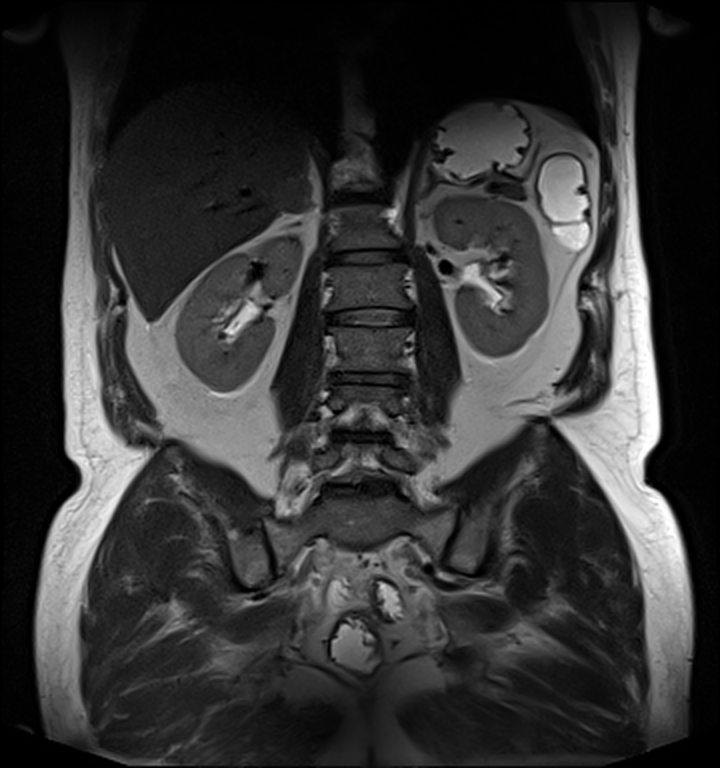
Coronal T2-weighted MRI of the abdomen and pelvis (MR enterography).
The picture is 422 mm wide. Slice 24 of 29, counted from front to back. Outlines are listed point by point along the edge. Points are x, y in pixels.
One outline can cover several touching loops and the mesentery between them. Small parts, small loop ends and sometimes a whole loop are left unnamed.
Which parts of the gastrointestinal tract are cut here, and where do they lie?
Seen on this image: the stomach to the left of the midline, the transverse colon to the left of the midline, the descending colon to the left of the midline, the sigmoid colon and the rectum.
The stomach is seen at outline (480, 100) (505, 100) (529, 116) (531, 145) (527, 159) (519, 167) (502, 169) (481, 183) (450, 183) (443, 175) (438, 177) (432, 167) (436, 130) (442, 114).
Transverse colon: outline (556, 152) (575, 154) (585, 162) (589, 170) (589, 197) (560, 193) (549, 187) (534, 191) (538, 164) (544, 156).
Descending colon: outline (542, 188) (591, 198) (593, 235) (583, 253) (564, 255) (554, 243) (550, 228) (536, 211) (536, 190).
The sigmoid colon is seen at outline (334, 574) (341, 574) (347, 580) (349, 591) (343, 603) (332, 611) (326, 609) (322, 594).
The rectum lies at outline (372, 576) (389, 578) (397, 586) (405, 613) (403, 619) (393, 625) (382, 623) (371, 614) (383, 634) (387, 663) (379, 677) (360, 681) (326, 657) (326, 640) (330, 626) (340, 612) (370, 609).